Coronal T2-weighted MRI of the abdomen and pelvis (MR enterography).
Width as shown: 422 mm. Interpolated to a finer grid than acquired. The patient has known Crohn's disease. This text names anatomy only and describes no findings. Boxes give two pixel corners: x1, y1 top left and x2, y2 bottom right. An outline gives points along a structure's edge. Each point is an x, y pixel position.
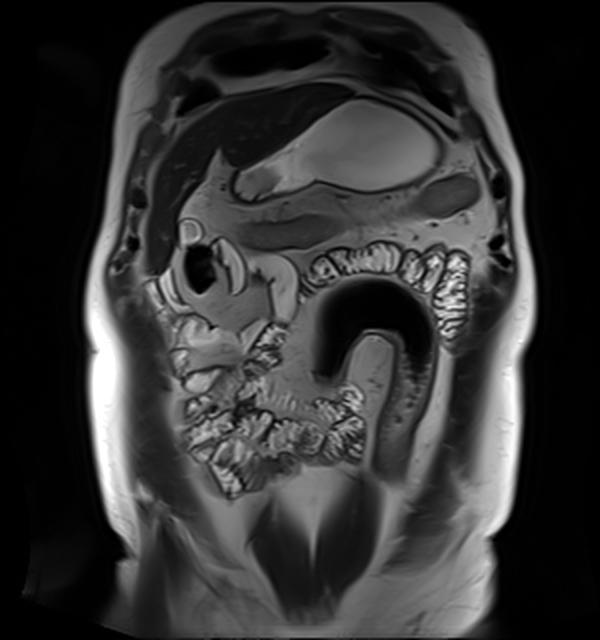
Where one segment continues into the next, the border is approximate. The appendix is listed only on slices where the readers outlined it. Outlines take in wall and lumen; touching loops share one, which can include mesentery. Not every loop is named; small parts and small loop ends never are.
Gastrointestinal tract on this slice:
- Stomach: box x1=230 y1=96 x2=445 y2=203
- Jejunum/ileum: outline 218,236 229,238 240,258 246,254 281,252 297,262 300,272 307,270 316,256 330,248 363,248 374,240 391,240 420,252 436,242 443,242 448,248 465,250 471,256 467,282 469,315 455,342 455,351 440,343 440,318 432,311 430,294 416,291 395,273 362,271 342,275 300,303 289,322 285,341 279,348 281,363 267,372 273,395 291,394 303,404 318,396 335,398 336,386 344,380 359,386 365,394 363,407 359,410 359,415 365,420 365,449 363,459 357,465 347,461 333,465 302,463 293,475 266,471 265,485 259,491 244,493 237,499 226,499 218,491 208,466 196,463 184,449 180,434 188,424 182,415 182,402 192,394 170,371 168,352 174,347 174,336 165,323 158,321 146,297 144,284 164,270 173,270 177,289 191,309 212,324 232,332 256,318 267,318 270,315 268,288 246,287 239,295 230,295 226,272 215,257 213,267 217,270 217,283 205,295 192,293 184,275 184,248 188,244 209,246, excluding the area inside outline 192,348 196,350 225,350 226,348 239,350 245,359 239,365 216,363 207,367 188,369 188,356 and outline 268,402 277,402 277,405 282,410 285,410 290,414 297,414 297,417 288,417 287,415 285,417 276,417 276,414 271,409 266,409 264,407 264,404 267,404
- Transverse colon: outline 456,172 469,172 477,178 479,197 475,203 447,217 376,223 342,233 333,241 307,249 248,249 238,239 240,228 248,222 281,222 304,214 329,214 336,218 351,216 359,220 362,216 377,218 382,212 399,212 402,206 421,196 430,184
- Sigmoid colon: outline 362,278 389,278 396,284 407,286 439,318 437,375 423,421 413,440 411,473 399,485 384,481 372,465 372,436 394,375 392,346 383,337 368,333 355,344 347,360 347,377 339,385 324,387 312,375 312,362 316,357 316,318 322,298 334,288